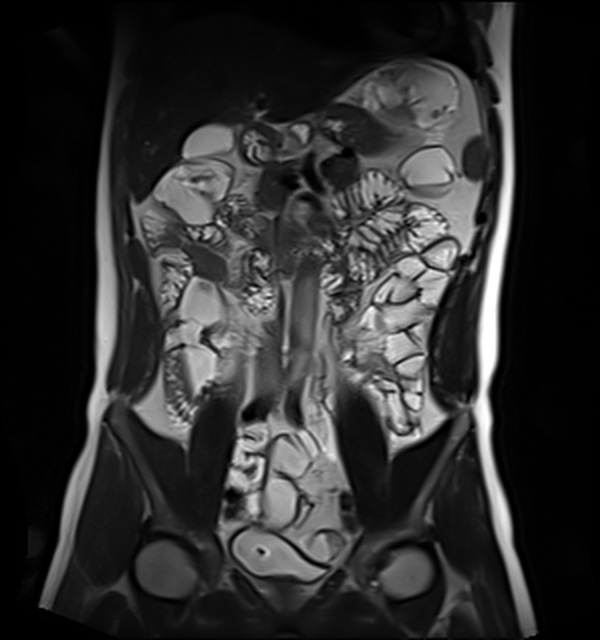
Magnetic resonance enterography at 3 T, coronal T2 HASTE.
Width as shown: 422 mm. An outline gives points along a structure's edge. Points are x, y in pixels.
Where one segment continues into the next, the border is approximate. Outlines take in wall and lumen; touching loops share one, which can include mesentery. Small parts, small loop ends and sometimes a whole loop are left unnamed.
This slice shows the stomach on both sides, the duodenum, the small bowel on both sides, the cecum on the right side, the ascending colon on the right side, the transverse colon on the left side, the descending colon on the left side and the sigmoid colon.
Bowel segments:
- Stomach: outline (250, 124) (267, 126) (281, 136) (275, 157) (263, 165) (250, 165) (238, 153) (238, 134); outline (298, 118) (307, 118) (313, 124) (313, 139) (307, 145) (298, 143) (288, 133) (290, 122); outline (336, 104) (359, 106) (379, 120) (387, 134) (385, 153) (377, 157) (362, 157) (324, 133) (318, 122)
- Duodenum: outline (342, 188) (345, 188) (351, 216) (349, 223) (353, 228) (343, 251) (332, 255) (329, 261) (323, 263) (311, 255) (298, 257) (301, 267) (293, 273) (283, 277) (270, 275) (264, 279) (258, 273) (258, 270) (267, 270) (270, 267) (270, 256) (264, 250) (277, 254) (280, 248) (291, 248) (300, 242) (315, 244) (334, 235) (330, 202) (334, 192)
- Small bowel: outline (228, 194) (241, 194) (245, 198) (247, 213) (257, 224) (257, 235) (246, 239) (227, 232) (227, 267) (230, 272) (237, 272) (242, 265) (242, 256) (254, 248) (261, 248) (269, 256) (269, 267) (258, 269) (257, 273) (267, 282) (269, 297) (275, 300) (275, 305) (267, 313) (250, 313) (233, 291) (220, 289) (205, 275) (194, 275) (179, 294) (177, 321) (164, 331) (164, 310) (158, 299) (162, 268) (160, 260) (146, 245) (140, 220) (148, 210) (157, 210) (177, 216) (188, 224) (207, 226) (218, 213) (214, 204) (225, 200); outline (172, 348) (179, 348) (181, 352) (181, 393) (190, 402) (195, 402) (217, 380) (209, 399) (199, 406) (187, 433) (176, 431) (168, 421) (166, 398) (162, 393) (164, 354); outline (214, 326) (225, 326) (233, 334) (231, 347) (221, 352) (221, 359) (218, 352) (204, 339) (204, 334); outline (252, 422) (263, 424) (267, 430) (267, 459) (263, 458) (259, 474) (259, 509) (255, 515) (238, 521) (246, 502) (237, 493) (224, 499) (224, 490) (228, 485) (226, 474) (232, 459) (230, 448) (236, 441) (236, 432) (240, 426); outline (324, 398) (331, 404) (335, 428) (333, 457) (320, 451) (318, 442) (308, 429) (308, 410); outline (368, 168) (377, 168) (395, 180) (404, 194) (413, 196) (418, 208) (435, 208) (441, 212) (449, 222) (449, 233) (459, 242) (453, 275) (435, 312) (429, 336) (429, 353) (425, 362) (427, 387) (421, 415) (409, 435) (398, 435) (382, 423) (378, 410) (364, 397) (361, 389) (356, 389) (348, 381) (340, 363) (340, 350) (348, 344) (355, 346) (360, 362) (380, 349) (386, 330) (383, 327) (362, 329) (358, 323) (380, 280) (363, 286) (359, 307) (343, 323) (334, 323) (330, 319) (328, 296) (320, 285) (320, 280) (342, 263) (352, 230) (362, 221) (354, 215) (346, 192) (358, 183)
- Cecum: outline (198, 342) (211, 346) (217, 352) (221, 360) (221, 373) (209, 389) (195, 401) (190, 401) (182, 393) (180, 346)
- Ascending colon: outline (198, 158) (221, 158) (235, 170) (231, 191) (225, 199) (213, 204) (215, 217) (207, 225) (188, 223) (150, 199) (152, 186) (166, 170); outline (194, 276) (205, 276) (219, 286) (225, 308) (225, 325) (214, 325) (203, 334) (207, 345) (201, 341) (182, 343) (164, 353) (164, 332) (178, 321) (180, 294)
- Transverse colon: outline (418, 60) (441, 64) (457, 79) (450, 79) (412, 101) (407, 106) (407, 115) (392, 115) (381, 105) (377, 109) (364, 107) (362, 86) (366, 80) (377, 80) (380, 70) (399, 70)
- Descending colon: outline (450, 80) (459, 82) (459, 105) (453, 125) (443, 138) (443, 145) (455, 156) (455, 187) (441, 197) (408, 195) (398, 181) (396, 164) (424, 141) (422, 130) (408, 115) (408, 106)
- Sigmoid colon: outline (300, 426) (309, 430) (319, 446) (319, 455) (313, 460) (311, 469) (293, 480) (313, 504) (313, 509) (299, 529) (274, 529) (262, 519) (268, 444) (276, 432); outline (320, 528) (333, 528) (345, 540) (335, 559) (329, 563) (312, 561) (300, 545) (302, 540)